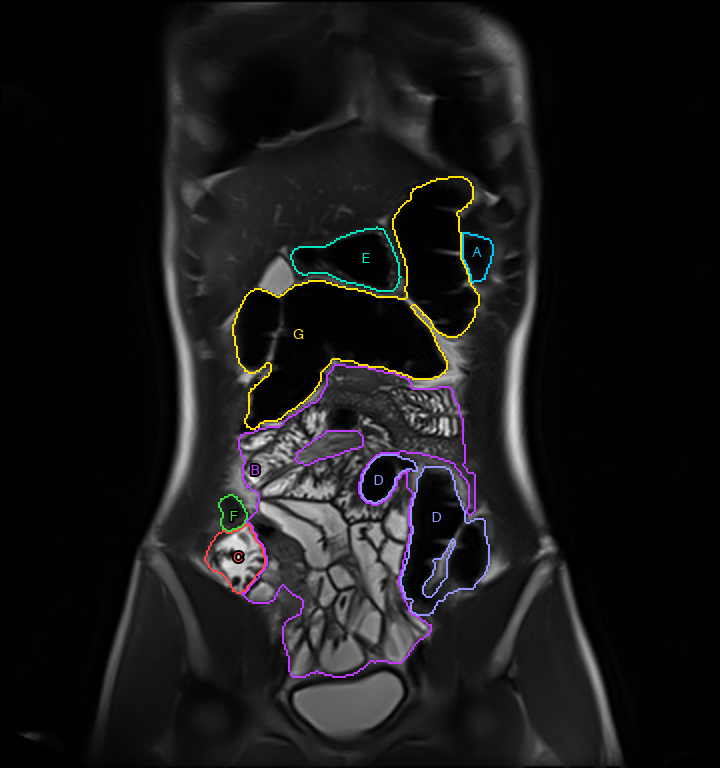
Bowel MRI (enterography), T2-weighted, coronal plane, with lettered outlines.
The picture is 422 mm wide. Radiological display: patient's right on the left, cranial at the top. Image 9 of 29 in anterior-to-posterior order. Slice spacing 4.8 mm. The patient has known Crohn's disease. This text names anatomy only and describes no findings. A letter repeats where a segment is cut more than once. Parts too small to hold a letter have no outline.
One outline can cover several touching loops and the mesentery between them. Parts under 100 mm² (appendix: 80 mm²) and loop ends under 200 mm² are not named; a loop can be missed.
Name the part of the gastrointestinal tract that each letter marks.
A: descending colon
B: small bowel
C: cecum
D: sigmoid colon
E: stomach
F: ascending colon
G: transverse colon